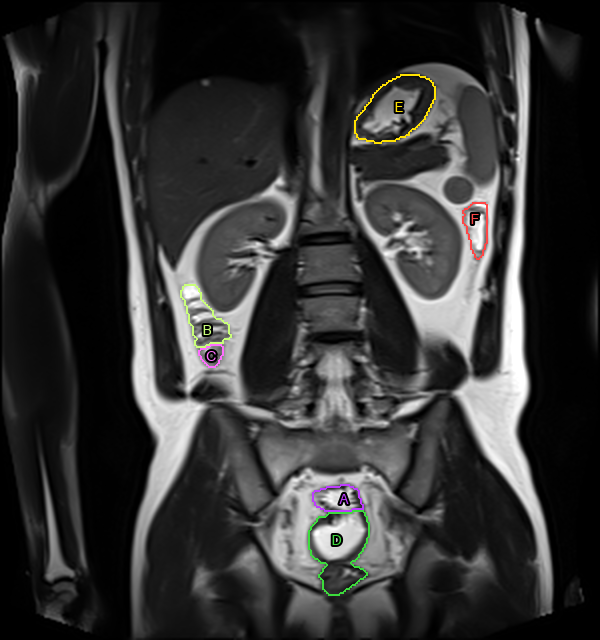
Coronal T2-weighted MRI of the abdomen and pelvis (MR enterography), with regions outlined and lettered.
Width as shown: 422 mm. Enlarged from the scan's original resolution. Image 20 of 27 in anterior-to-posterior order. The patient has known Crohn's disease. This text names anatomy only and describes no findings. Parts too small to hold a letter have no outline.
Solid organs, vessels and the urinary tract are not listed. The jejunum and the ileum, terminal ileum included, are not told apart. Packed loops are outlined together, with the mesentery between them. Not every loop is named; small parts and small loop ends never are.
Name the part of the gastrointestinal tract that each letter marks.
A: sigmoid colon
B: ascending colon
C: cecum
D: rectum
E: stomach
F: descending colon